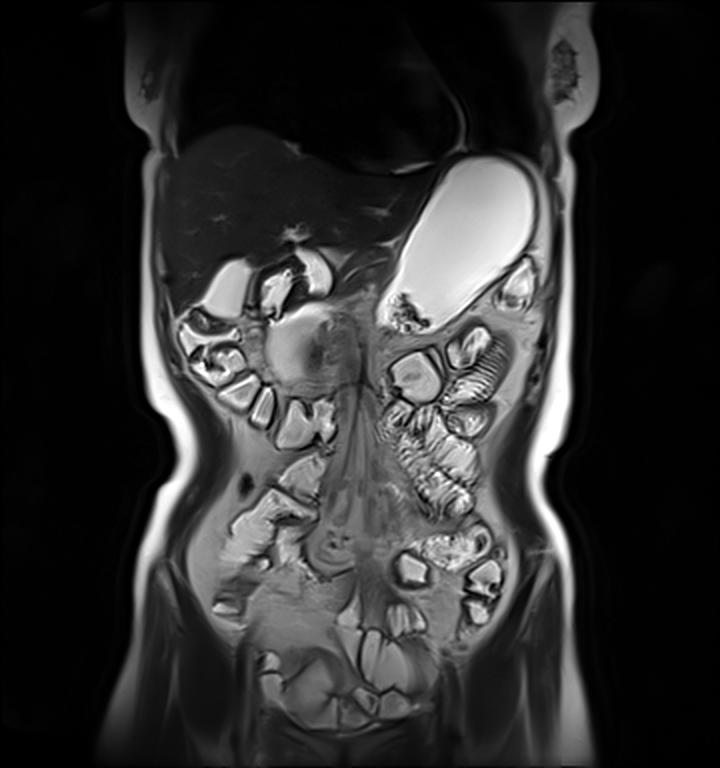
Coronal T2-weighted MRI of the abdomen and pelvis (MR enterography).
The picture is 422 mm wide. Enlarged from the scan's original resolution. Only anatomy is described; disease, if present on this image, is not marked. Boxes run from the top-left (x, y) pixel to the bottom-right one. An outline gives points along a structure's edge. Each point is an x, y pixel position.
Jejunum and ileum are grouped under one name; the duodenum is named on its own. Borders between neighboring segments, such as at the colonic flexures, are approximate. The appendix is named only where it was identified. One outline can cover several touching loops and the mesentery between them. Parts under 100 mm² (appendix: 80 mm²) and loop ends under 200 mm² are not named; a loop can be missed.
Seen on this image: the stomach on both sides of the midline, the duodenum, the small intestine on both sides of the midline, the transverse colon on both sides of the midline, the descending colon to the left of the midline and the sigmoid colon to the left of the midline.
Stomach, 2 separate parts: box (254, 256) to (337, 389); outline 472,152 501,154 529,168 541,194 535,241 487,293 435,337 418,339 380,331 372,325 370,312 390,281 394,262 416,214 426,198 432,197 452,162.
The duodenum occupies outline 300,244 315,246 333,264 335,289 327,297 312,297 308,293 292,251.
The small intestine appears in 3 parts: outline 332,444 323,485 315,494 319,517 305,538 311,544 311,553 305,559 316,570 347,568 343,579 327,591 316,591 295,571 278,573 277,579 253,588 245,612 249,623 243,631 214,625 208,612 214,607 216,592 224,580 238,573 224,559 232,516 275,482 284,466 302,454; outline 362,558 379,568 390,594 415,600 427,614 427,627 400,633 397,639 413,654 421,672 413,695 418,702 431,705 423,713 351,733 304,731 281,711 266,705 258,683 258,662 264,650 275,652 285,679 289,680 300,671 304,656 321,648 339,660 335,693 345,696 361,688 366,682 360,670 350,665 342,646 330,637 330,624 342,609 353,582 359,594 361,623 366,628 384,631 378,604 366,589 368,580 360,577; outline 498,328 513,342 511,357 515,363 507,381 493,396 499,404 499,419 477,442 483,450 485,471 473,506 473,515 481,518 493,534 493,547 477,563 452,573 420,559 408,547 418,536 443,534 454,522 434,521 414,503 410,484 396,469 388,451 392,442 374,441 374,420 392,398 406,404 433,404 446,393 456,372 486,357.
Transverse colon, 4 separate parts: outline 196,306 220,320 237,322 241,328 247,365 255,368 264,382 271,382 279,396 279,411 269,429 250,429 239,413 216,401 214,390 204,387 186,365 186,356 176,341 176,328; box (272, 394) to (339, 451); outline 470,320 481,320 489,328 491,345 473,365 452,371 433,403 406,403 380,391 380,378 400,354 428,342 439,350; outline 524,254 535,254 539,264 539,283 527,317 523,321 508,321 496,313 492,294.
The descending colon lies at outline 496,544 501,544 507,550 505,581 492,583 475,577 466,579 462,572 487,560 488,554.
The sigmoid colon appears in 2 parts: box (392, 548) to (431, 591); box (456, 578) to (503, 641).